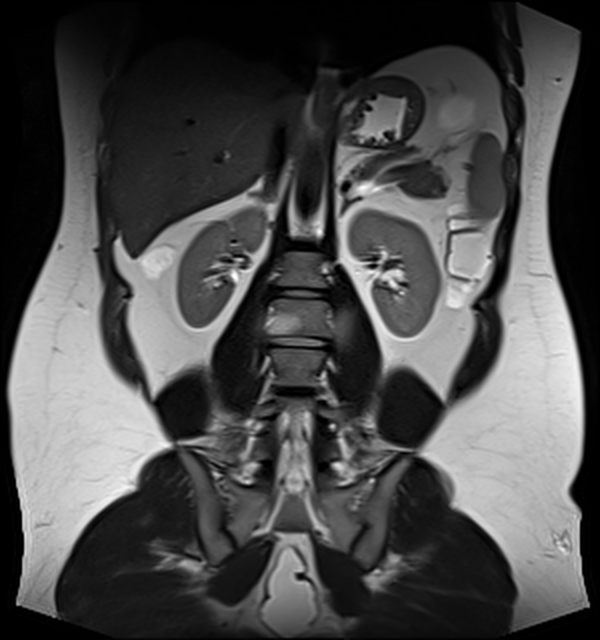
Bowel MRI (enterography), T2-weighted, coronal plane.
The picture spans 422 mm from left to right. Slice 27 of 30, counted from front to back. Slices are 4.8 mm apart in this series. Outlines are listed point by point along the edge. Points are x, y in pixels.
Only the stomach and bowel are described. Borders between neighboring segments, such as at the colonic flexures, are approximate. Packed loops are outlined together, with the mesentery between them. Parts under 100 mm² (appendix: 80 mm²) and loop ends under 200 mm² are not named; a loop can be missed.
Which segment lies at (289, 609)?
Rectum.
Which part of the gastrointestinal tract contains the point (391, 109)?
Stomach.
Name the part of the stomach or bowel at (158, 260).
Ascending colon.
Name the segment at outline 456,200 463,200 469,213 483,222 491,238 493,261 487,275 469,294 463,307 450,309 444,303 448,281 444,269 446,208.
Descending colon.
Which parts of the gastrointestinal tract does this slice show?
The slice passes through the stomach to the left of the midline, the ascending colon to the right of the midline, the descending colon to the left of the midline and the rectum.